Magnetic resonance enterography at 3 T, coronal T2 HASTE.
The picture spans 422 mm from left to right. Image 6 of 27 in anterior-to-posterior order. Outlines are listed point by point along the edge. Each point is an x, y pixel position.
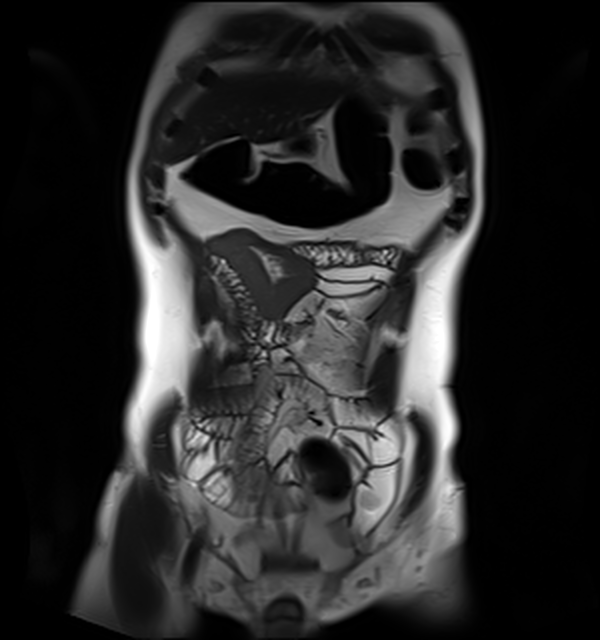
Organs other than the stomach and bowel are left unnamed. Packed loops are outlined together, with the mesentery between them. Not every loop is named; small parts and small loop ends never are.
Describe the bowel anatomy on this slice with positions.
The slice passes through the stomach, the small intestine on both sides of the midline, the transverse colon on both sides of the midline, the descending colon on the patient's left and the sigmoid colon.
The stomach lies at outline (310, 128) (315, 130) (317, 136) (315, 153) (309, 157) (288, 155) (282, 144) (294, 136) (305, 134).
The small intestine lies at outline (236, 228) (251, 228) (272, 244) (288, 248) (292, 247) (292, 242) (300, 240) (353, 240) (360, 246) (397, 244) (413, 256) (411, 267) (402, 271) (391, 284) (385, 305) (371, 317) (365, 321) (355, 317) (336, 321) (316, 313) (313, 325) (303, 330) (305, 345) (299, 350) (299, 357) (306, 364) (327, 360) (335, 372) (338, 388) (351, 390) (356, 396) (375, 390) (392, 414) (397, 412) (403, 416) (403, 463) (397, 467) (372, 467) (357, 483) (352, 483) (350, 464) (340, 450) (325, 437) (310, 435) (297, 448) (299, 463) (307, 472) (303, 495) (299, 499) (309, 506) (309, 513) (292, 515) (289, 519) (228, 513) (210, 503) (182, 473) (180, 436) (182, 424) (188, 417) (186, 406) (190, 386) (198, 372) (226, 355) (224, 328) (216, 319) (216, 308) (223, 308) (226, 320) (234, 317) (232, 298) (221, 283) (210, 279) (206, 269) (206, 244) (210, 238), not counting the area inside outline (256, 252) (261, 252) (270, 260) (281, 264) (285, 270) (285, 275) (278, 275) (275, 281) (272, 281) (266, 264) (262, 263) (262, 258), outline (232, 362) (234, 364) (245, 362) (249, 366) (251, 383) (248, 383) (247, 385) (224, 385) (226, 382) (233, 380) (238, 374) (244, 373) (241, 369) (230, 369), outline (264, 376) (267, 376) (265, 389) (256, 399) (256, 386) (254, 385) (254, 382) (258, 378) (263, 378) and outline (290, 398) (303, 404) (307, 412) (305, 419) (299, 425) (280, 425) (268, 435) (278, 417) (280, 406).
Transverse colon: outline (348, 96) (365, 98) (385, 116) (387, 137) (393, 148) (391, 197) (363, 217) (327, 229) (282, 225) (263, 215) (226, 205) (190, 187) (178, 177) (200, 152) (226, 140) (245, 138) (251, 146) (256, 172) (264, 160) (303, 162) (330, 180) (343, 184) (346, 180) (336, 157) (332, 116) (338, 104).
The descending colon lies in 2 separate regions: outline (412, 140) (425, 140) (437, 156) (443, 172) (441, 189) (416, 191) (404, 181) (398, 156) (400, 150); outline (414, 108) (423, 110) (431, 120) (429, 131) (421, 137) (412, 137) (404, 129) (404, 118).
The sigmoid colon is seen at outline (308, 438) (323, 438) (335, 446) (349, 466) (352, 492) (372, 468) (401, 466) (401, 483) (393, 507) (375, 531) (355, 547) (338, 545) (326, 529) (328, 524) (348, 513) (352, 492) (346, 493) (339, 501) (328, 501) (312, 489) (312, 474) (302, 465) (298, 455) (300, 444).